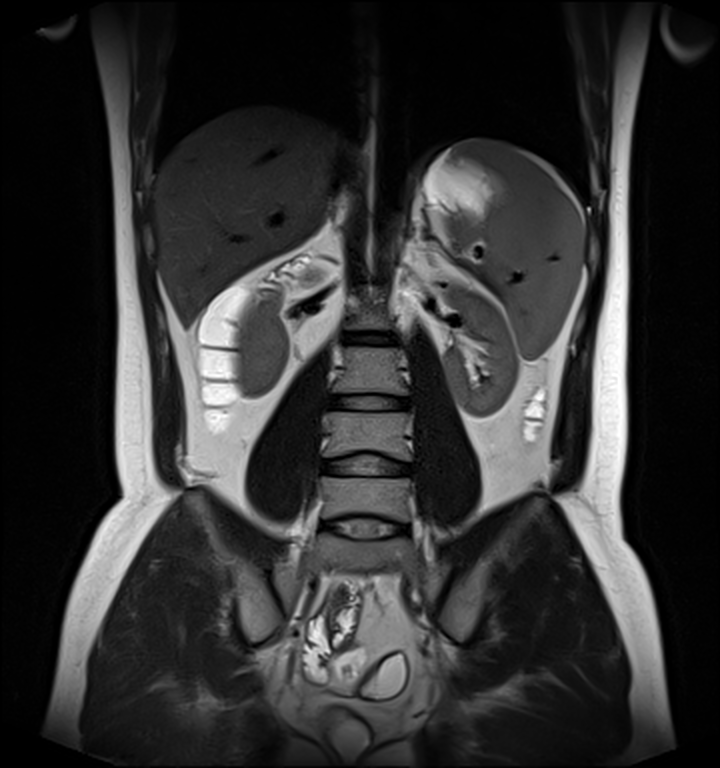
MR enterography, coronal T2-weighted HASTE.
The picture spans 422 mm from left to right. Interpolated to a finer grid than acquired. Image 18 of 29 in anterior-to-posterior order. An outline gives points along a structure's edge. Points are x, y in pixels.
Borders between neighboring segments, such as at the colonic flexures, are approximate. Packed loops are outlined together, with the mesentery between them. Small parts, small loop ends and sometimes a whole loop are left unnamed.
The slice passes through the stomach on the patient's left, the duodenum on the patient's right, the small intestine, the ascending colon on the patient's right, the descending colon on the patient's left, the sigmoid colon and the rectum.
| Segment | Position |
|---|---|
| stomach | outline 446,146 461,146 501,176 501,199 483,219 469,213 444,217 424,203 420,176 432,156 |
| duodenum | outline 300,252 309,252 315,258 313,279 285,293 258,297 258,282 274,266 |
| small intestine | outline 342,582 351,582 361,588 363,603 359,623 353,639 350,637 339,649 327,654 325,671 331,678 329,683 314,685 300,669 306,624 328,592; outline 352,644 367,648 365,663 357,672 355,681 342,683 334,673 334,656 |
| ascending colon | outline 232,284 243,284 251,296 249,311 239,326 241,397 229,406 227,427 221,433 212,433 204,421 204,406 198,395 194,328 206,304 |
| descending colon | outline 538,386 543,386 549,394 547,415 539,439 528,443 520,433 522,406 |
| sigmoid colon | outline 392,650 403,650 409,658 409,679 401,693 390,689 378,661 |
| rectum | outline 334,704 357,710 373,726 373,747 357,761 338,759 322,737 318,718 324,708; outline 374,668 379,670 392,692 399,692 397,697 370,703 352,695 362,678 |